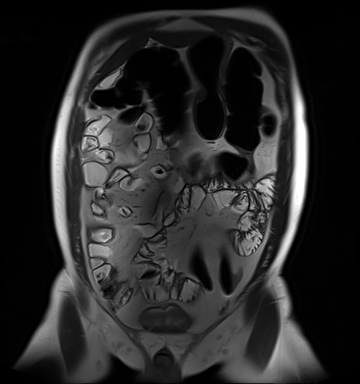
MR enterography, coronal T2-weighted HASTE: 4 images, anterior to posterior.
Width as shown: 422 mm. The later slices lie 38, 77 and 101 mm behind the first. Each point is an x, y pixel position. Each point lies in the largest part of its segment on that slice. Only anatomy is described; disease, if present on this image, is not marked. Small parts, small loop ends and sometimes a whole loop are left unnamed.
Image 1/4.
Stomach (212, 51), small intestine (268, 182), transverse colon (158, 71), descending colon (268, 122), sigmoid colon (228, 280).
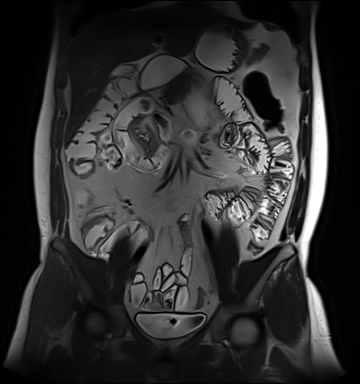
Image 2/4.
Stomach (220, 49), duodenum (159, 71), small intestine (263, 209), cecum (93, 231), ascending colon (79, 152), transverse colon (129, 91), descending colon (256, 88), sigmoid colon (201, 294).
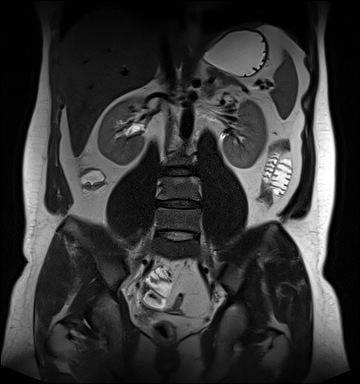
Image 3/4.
Stomach (242, 53), small intestine (164, 286), ascending colon (91, 179), descending colon (265, 195), sigmoid colon (175, 309), rectum (166, 331).
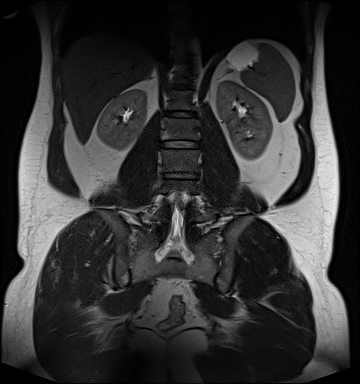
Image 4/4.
Stomach (245, 55), rectum (177, 307).
In order along the tract: stomach on images 1, 2, 3 and 4; duodenum on image 2; small intestine on images 1, 2 and 3; cecum on image 2; ascending colon on images 2 and 3; transverse colon on images 1 and 2; descending colon on images 1, 2 and 3; sigmoid colon on images 1, 2 and 3; rectum on images 3 and 4.